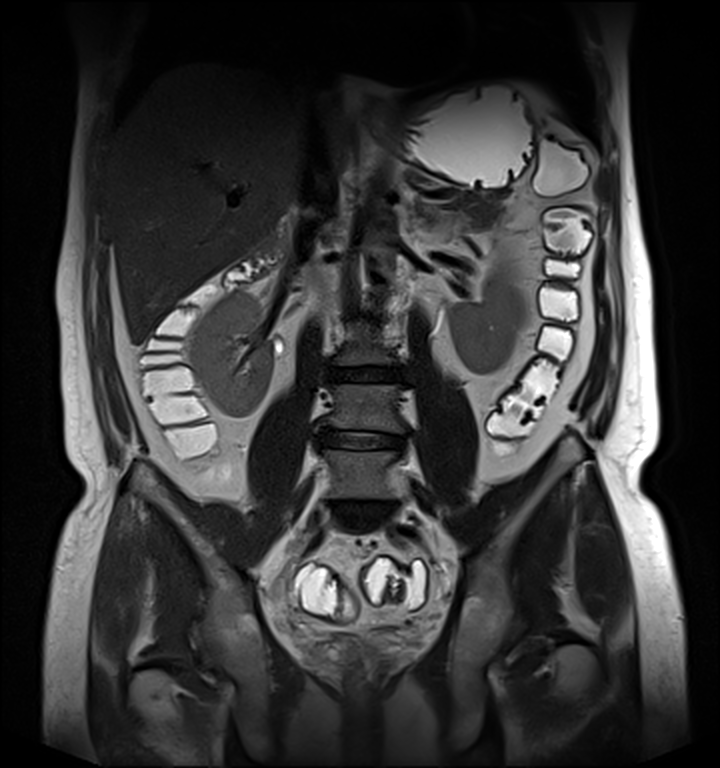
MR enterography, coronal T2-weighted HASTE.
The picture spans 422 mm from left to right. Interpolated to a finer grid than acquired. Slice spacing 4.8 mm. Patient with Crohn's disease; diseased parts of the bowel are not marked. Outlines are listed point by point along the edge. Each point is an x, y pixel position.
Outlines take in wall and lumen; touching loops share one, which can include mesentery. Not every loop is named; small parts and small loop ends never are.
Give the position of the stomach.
Outline 478,80 503,80 525,92 533,110 535,151 527,171 513,187 476,195 444,185 417,167 402,163 388,147 388,132 412,98.
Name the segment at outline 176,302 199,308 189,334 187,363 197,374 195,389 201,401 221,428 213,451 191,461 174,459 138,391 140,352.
Ascending colon.
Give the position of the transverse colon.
Outline 208,282 213,282 215,293 203,313 198,315 200,308 197,305 188,307 180,300 189,296 194,288; outline 540,132 589,156 591,171 585,187 557,199 540,199 530,191 528,176 536,163 534,140.
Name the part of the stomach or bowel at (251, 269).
Duodenum.
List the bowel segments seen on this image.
Seen on this image: the stomach, the duodenum on the right side, the ascending colon on the right side, the transverse colon on both sides, the descending colon on the left side, the sigmoid colon on both sides and the rectum.